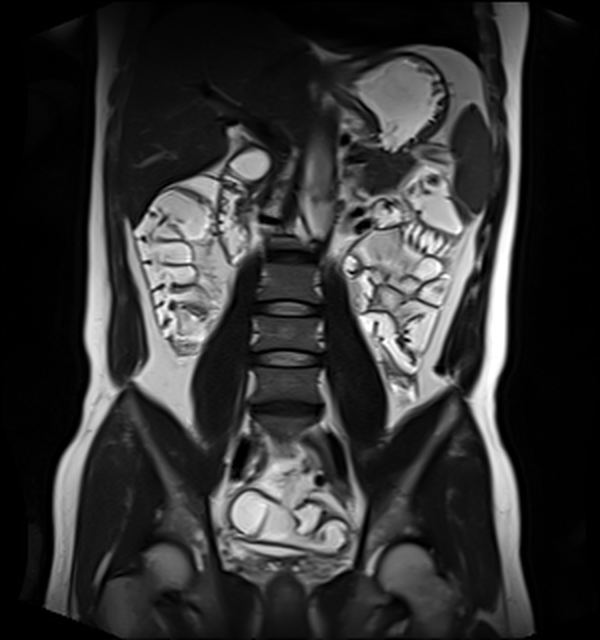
Coronal T2-weighted MRI of the abdomen and pelvis (MR enterography).
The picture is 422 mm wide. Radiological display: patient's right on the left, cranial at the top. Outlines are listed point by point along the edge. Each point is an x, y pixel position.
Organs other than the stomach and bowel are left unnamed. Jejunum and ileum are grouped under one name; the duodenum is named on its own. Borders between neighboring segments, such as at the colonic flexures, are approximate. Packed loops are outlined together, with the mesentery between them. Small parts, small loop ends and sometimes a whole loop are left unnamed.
Seen on this image: the stomach on the left side, the duodenum, the small intestine on the left side, the ascending colon on the right side, the descending colon on the left side and the sigmoid colon on both sides.
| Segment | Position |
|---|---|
| stomach | outline 398,52 421,54 443,72 449,88 449,111 445,123 427,141 392,155 378,149 370,139 366,120 357,109 348,105 346,86 362,68 |
| duodenum | outline 250,144 269,152 271,169 261,181 251,186 251,195 241,208 241,217 251,230 251,239 245,257 237,265 230,265 216,239 216,210 222,193 220,174 226,160 236,150 |
| small intestine | outline 378,198 397,200 408,218 441,234 449,244 443,256 445,271 449,274 447,297 439,308 437,325 415,373 398,371 388,352 375,339 364,337 356,329 354,286 342,271 342,258 348,246 364,232 374,229 368,206 |
| ascending colon | outline 198,172 205,172 221,182 219,205 213,212 211,227 201,239 191,242 193,263 215,292 217,315 207,328 199,351 195,355 178,357 156,327 132,230 150,200 164,186 181,182 |
| descending colon | outline 368,338 375,340 387,352 389,361 398,372 419,372 421,395 413,405 400,405 398,396 390,389 386,379 382,350; outline 420,166 433,166 449,180 451,197 465,224 461,237 453,245 441,233 422,225 402,197 404,184 |
| sigmoid colon | outline 242,488 259,488 281,500 290,510 304,498 315,498 329,504 349,524 347,547 333,557 326,557 312,551 312,542 305,535 290,533 279,545 258,543 240,535 230,527 226,510 230,500 |